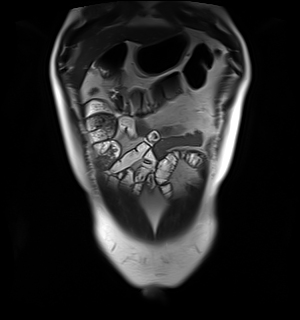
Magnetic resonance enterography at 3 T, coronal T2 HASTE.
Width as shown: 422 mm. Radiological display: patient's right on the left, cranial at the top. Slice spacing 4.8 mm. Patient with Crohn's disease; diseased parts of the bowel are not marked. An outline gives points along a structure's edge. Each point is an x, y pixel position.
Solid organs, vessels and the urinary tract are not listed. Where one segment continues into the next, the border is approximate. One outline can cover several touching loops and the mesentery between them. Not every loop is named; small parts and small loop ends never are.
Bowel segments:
- Stomach: outline 178,33 185,33 189,41 189,47 180,63 174,68 159,75 148,76 144,74 135,62 135,48 137,46 140,47 158,42
- Small bowel: outline 91,99 101,99 106,101 116,117 120,116 125,112 136,121 138,117 140,117 151,130 157,130 162,138 173,136 166,133 163,134 163,127 179,125 181,128 184,129 184,131 177,134 177,136 182,136 188,133 193,135 196,130 199,130 201,132 201,141 198,146 184,145 170,148 167,151 174,149 200,151 206,158 204,164 200,168 195,168 190,166 182,159 179,159 169,178 169,181 172,185 172,194 169,198 166,198 157,187 153,189 144,187 141,193 137,196 128,189 123,189 117,184 110,183 99,165 100,158 97,158 93,155 91,143 83,122 82,106, minus the area inside outline 118,133 125,134 130,140 135,140 139,136 141,136 142,140 122,154 122,145 115,138 and outline 141,160 141,161 140,162 140,164 136,168 133,168 132,166 135,163 136,163
- Transverse colon: outline 118,41 124,42 128,48 127,58 123,64 123,71 127,85 126,92 134,88 146,89 149,97 149,88 152,83 172,72 177,71 180,73 182,71 183,66 190,57 194,47 197,44 206,44 212,52 215,49 218,49 220,51 220,56 217,57 214,55 212,66 207,70 206,81 202,87 195,90 188,87 174,99 167,100 154,112 142,117 132,116 126,111 118,112 115,104 109,98 107,92 104,89 99,71 95,69 93,65 94,58 97,55 106,53 112,45